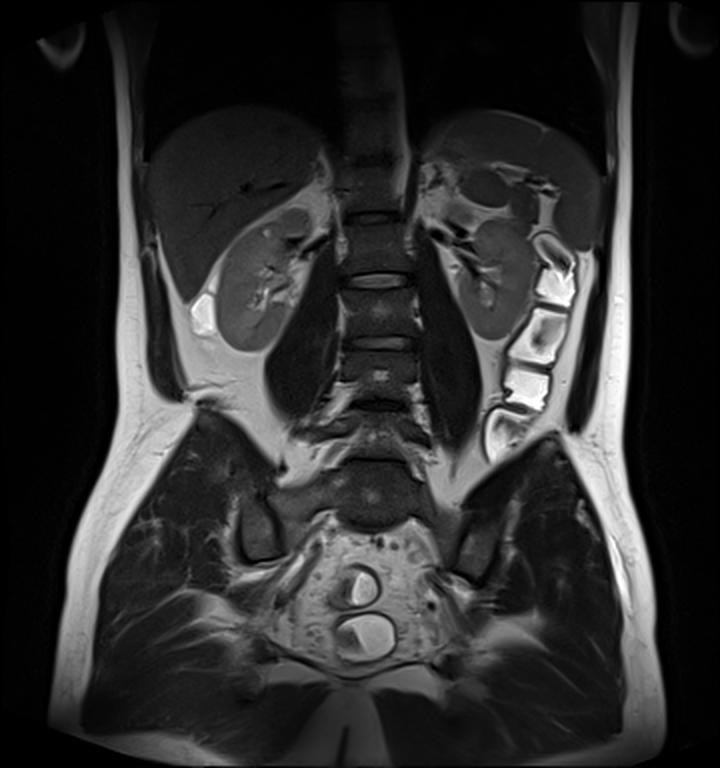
Coronal T2-weighted MRI of the abdomen and pelvis (MR enterography).
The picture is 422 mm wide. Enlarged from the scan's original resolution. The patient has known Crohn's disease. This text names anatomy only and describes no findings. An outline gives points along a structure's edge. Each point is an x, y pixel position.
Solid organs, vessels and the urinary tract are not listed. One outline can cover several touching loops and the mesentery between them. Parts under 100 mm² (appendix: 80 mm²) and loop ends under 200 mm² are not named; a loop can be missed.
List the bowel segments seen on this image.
This slice shows the ascending colon to the right of the midline, the descending colon to the left of the midline, the sigmoid colon and the rectum.
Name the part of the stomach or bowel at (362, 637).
Rectum.
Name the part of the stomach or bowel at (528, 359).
Descending colon.
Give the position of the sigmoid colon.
Outline (350, 564) (365, 564) (369, 567) (362, 567) (363, 573) (353, 581) (340, 583) (342, 568).
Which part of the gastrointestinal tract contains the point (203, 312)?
Ascending colon.